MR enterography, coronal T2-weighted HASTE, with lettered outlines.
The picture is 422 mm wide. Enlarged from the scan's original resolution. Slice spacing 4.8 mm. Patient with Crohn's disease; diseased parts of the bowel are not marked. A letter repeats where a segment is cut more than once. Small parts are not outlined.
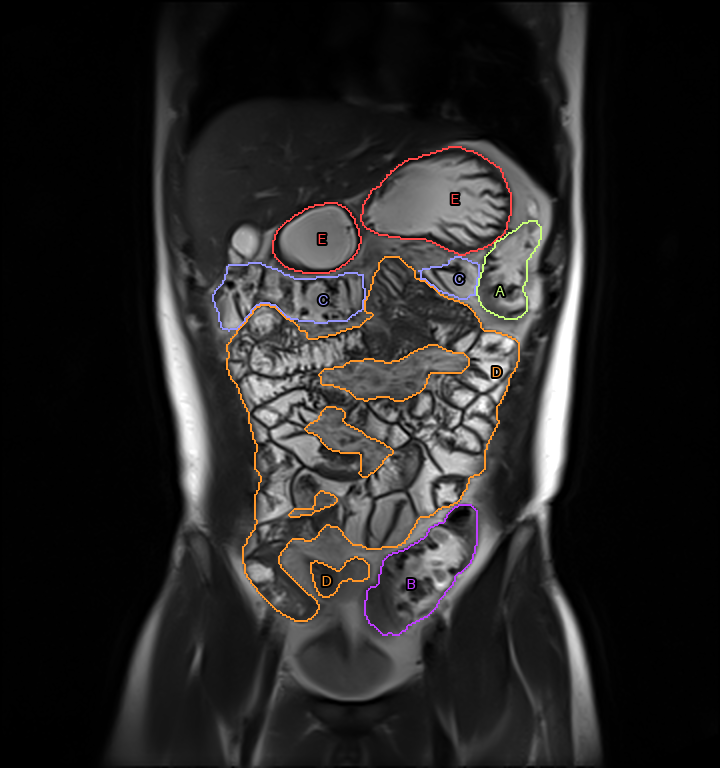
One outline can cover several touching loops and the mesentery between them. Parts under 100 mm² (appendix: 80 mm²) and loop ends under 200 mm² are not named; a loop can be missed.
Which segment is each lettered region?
A: descending colon
B: sigmoid colon
C: transverse colon
D: jejunum/ileum
E: stomach